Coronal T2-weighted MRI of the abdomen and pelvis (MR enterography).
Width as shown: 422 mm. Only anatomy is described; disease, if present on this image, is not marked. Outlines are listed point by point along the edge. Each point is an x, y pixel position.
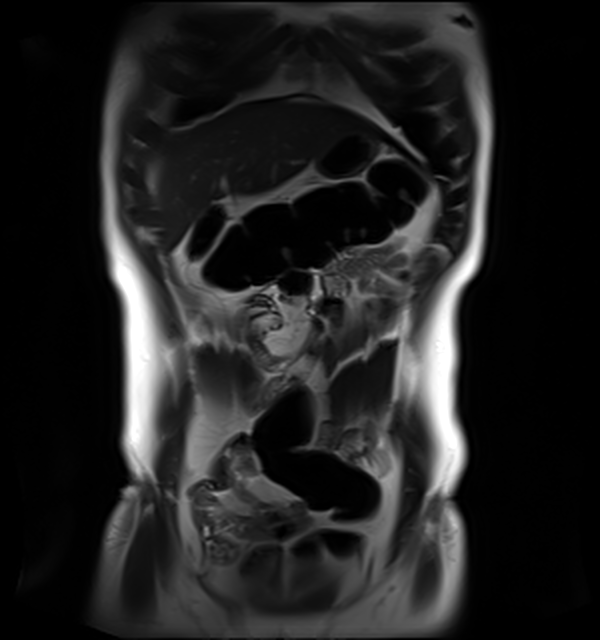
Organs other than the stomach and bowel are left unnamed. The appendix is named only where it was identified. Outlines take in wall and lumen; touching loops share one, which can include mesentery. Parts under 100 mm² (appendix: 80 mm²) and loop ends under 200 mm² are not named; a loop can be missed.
{"stomach": "outline 366,130 377,130 381,134 379,153 359,175 334,179 318,173 318,158 340,136", "small intestine": "outline 238,432 251,434 251,457 257,468 257,473 245,487 260,502 282,514 289,514 290,504 299,502 309,523 283,541 254,541 224,533 223,537 237,546 239,555 235,561 222,565 214,563 202,551 186,492 194,482 210,475 214,456 226,440, minus the area inside outline 230,490 233,490 242,502 251,506 253,511 249,515 224,511 220,494 and outline 290,524 293,524 293,531 288,531 286,529 286,526 289,526; outline 272,282 291,294 287,301 277,306 283,316 281,329 272,331 265,340 265,345 272,354 283,356 289,362 283,370 289,383 277,395 270,395 268,391 268,382 274,374 266,371 254,359 244,338 238,339 232,331 234,320 244,307 244,300; outline 262,544 277,544 281,548 281,559 277,567 251,577 242,575 240,566 244,558; outline 382,246 393,246 396,252 407,258 401,268 407,272 407,279 398,279 391,273 376,269 375,273 391,288 389,293 362,293 356,280 351,280 351,291 343,300 345,311 341,327 332,329 326,321 323,335 337,344 346,332 367,328 367,337 359,349 340,359 328,375 321,359 302,355 304,342 312,331 312,320 306,313 306,296 300,294 308,291 310,274 325,272 340,252 348,248 369,250; outline 352,362 361,362 361,373 343,402 343,427 367,428 371,432 373,449 387,460 387,471 381,477 374,477 318,445 320,424 332,417 332,380", "transverse colon": "outline 380,158 399,158 407,162 431,188 411,223 394,231 385,241 346,247 338,251 325,267 288,269 271,281 233,293 208,287 202,281 200,268 203,259 195,263 186,261 184,246 188,234 206,206 225,206 227,228 256,204 287,202 322,184 344,180 363,182 368,168", "sigmoid colon": "outline 294,388 305,388 313,396 313,431 309,441 299,449 333,454 342,462 369,474 381,488 381,503 371,519 347,523 334,521 330,517 331,509 310,509 301,497 264,475 258,455 256,422 282,394"}